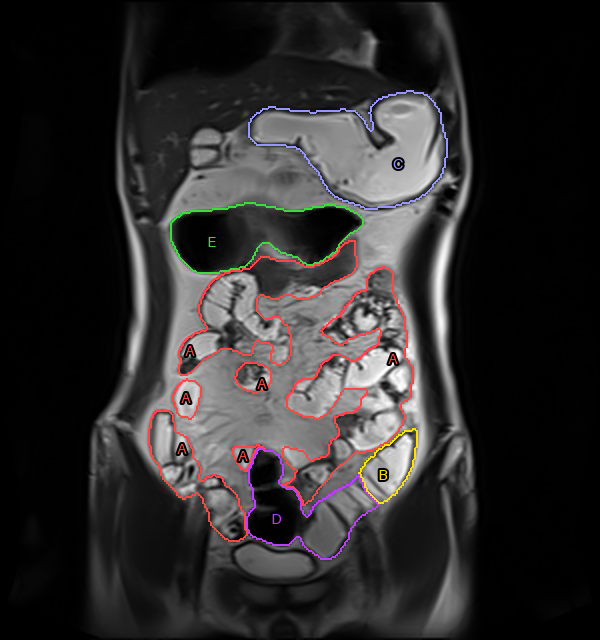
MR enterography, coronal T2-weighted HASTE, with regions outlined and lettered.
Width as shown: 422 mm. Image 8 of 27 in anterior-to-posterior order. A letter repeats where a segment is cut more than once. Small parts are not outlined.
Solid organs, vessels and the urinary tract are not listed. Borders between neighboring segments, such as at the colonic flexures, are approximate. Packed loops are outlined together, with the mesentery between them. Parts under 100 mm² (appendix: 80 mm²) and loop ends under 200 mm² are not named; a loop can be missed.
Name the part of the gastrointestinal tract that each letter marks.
A: small intestine
B: descending colon
C: stomach
D: sigmoid colon
E: transverse colon